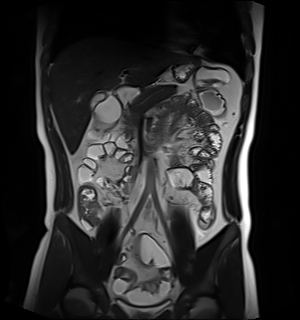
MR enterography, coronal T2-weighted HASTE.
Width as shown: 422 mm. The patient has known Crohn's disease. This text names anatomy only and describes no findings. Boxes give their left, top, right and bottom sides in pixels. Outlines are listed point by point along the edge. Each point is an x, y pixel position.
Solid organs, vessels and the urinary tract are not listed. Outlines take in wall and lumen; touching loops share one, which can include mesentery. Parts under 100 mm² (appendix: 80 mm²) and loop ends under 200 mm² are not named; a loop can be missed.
Stomach and bowel:
- Stomach: box left=171, top=56, right=200, bottom=83
- Duodenum: box left=114, top=84, right=141, bottom=106; box left=155, top=124, right=166, bottom=144; box left=163, top=101, right=169, bottom=120
- Small intestine (jejunum and ileum): outline (122, 133) (125, 133) (130, 138) (129, 145) (133, 154) (132, 161) (129, 164) (131, 166) (131, 178) (127, 183) (125, 192) (122, 192) (121, 195) (115, 195) (111, 190) (102, 188) (95, 181) (96, 178) (100, 176) (106, 177) (113, 182) (122, 177) (124, 168) (127, 164) (109, 156) (96, 161) (97, 170) (89, 183) (90, 185) (83, 184) (79, 187) (81, 184) (77, 178) (77, 168) (86, 155) (88, 146) (95, 143) (102, 144) (108, 141) (114, 141) (116, 137); outline (96, 200) (100, 206) (100, 209) (97, 212) (100, 219) (93, 230) (86, 231) (81, 224) (85, 225) (89, 221) (88, 212) (90, 209) (91, 203); box left=112, top=267, right=173, bottom=306; box left=119, top=253, right=127, bottom=263; outline (185, 92) (189, 92) (191, 94) (191, 96) (212, 117) (214, 122) (219, 127) (218, 131) (222, 139) (222, 144) (217, 156) (213, 159) (214, 166) (212, 169) (212, 174) (210, 174) (211, 183) (203, 182) (199, 179) (196, 173) (194, 173) (187, 167) (171, 165) (171, 162) (175, 158) (182, 165) (189, 166) (193, 162) (193, 158) (188, 153) (189, 149) (194, 146) (203, 145) (194, 139) (194, 128) (188, 126) (186, 115) (180, 113) (177, 109) (172, 107) (171, 99) (174, 96) (180, 95)
- Cecum: outline (81, 186) (84, 187) (84, 194) (92, 200) (87, 212) (88, 221) (85, 224) (81, 223) (78, 215) (78, 190)
- Ascending colon: outline (83, 185) (89, 185) (95, 190) (96, 199) (94, 201) (85, 194) (85, 187)
- Transverse colon: box left=86, top=96, right=122, bottom=142; box left=193, top=65, right=231, bottom=95
- Descending colon: outline (199, 214) (213, 220) (214, 224) (210, 226) (206, 230) (201, 229) (197, 226) (197, 218); outline (211, 87) (219, 87) (218, 91) (225, 100) (226, 111) (221, 117) (211, 115) (203, 108) (199, 100) (198, 96) (206, 92)
- Sigmoid colon: box left=135, top=233, right=171, bottom=269; outline (171, 166) (187, 168) (191, 172) (196, 174) (196, 176) (200, 181) (206, 183) (211, 187) (213, 194) (212, 202) (215, 204) (217, 213) (217, 218) (215, 222) (213, 219) (199, 212) (203, 202) (191, 190) (186, 188) (179, 189) (173, 187) (169, 183) (166, 178) (165, 172) (166, 169)